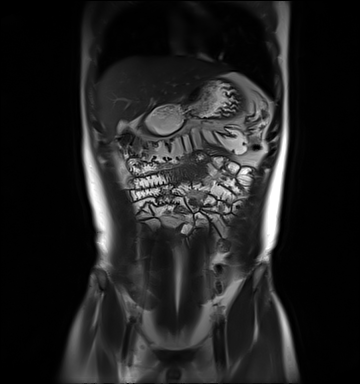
Coronal T2-weighted single-shot (HASTE) MR enterography.
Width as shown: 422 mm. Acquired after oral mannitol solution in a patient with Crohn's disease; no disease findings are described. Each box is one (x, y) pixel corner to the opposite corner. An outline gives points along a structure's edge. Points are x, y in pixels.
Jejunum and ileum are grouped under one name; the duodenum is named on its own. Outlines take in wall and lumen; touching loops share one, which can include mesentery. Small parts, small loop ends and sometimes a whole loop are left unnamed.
This slice shows the stomach on both sides of the midline, the small bowel on both sides of the midline, the transverse colon on both sides of the midline, the descending colon to the left of the midline and the sigmoid colon to the left of the midline.
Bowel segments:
- Stomach: outline 216,76 236,82 245,95 245,109 237,117 224,121 214,119 188,120 179,130 164,137 154,136 143,130 141,119 152,108 167,101 180,102 206,79
- Small bowel: outline 209,148 220,149 231,160 241,165 251,166 254,169 248,196 243,201 240,213 228,227 226,238 230,242 229,250 226,252 217,251 211,256 206,255 207,249 213,242 212,227 208,224 195,228 192,235 192,243 186,247 183,237 177,231 177,228 184,222 193,220 189,214 166,212 159,217 161,226 158,229 154,231 148,230 143,237 140,237 132,204 127,192 127,180 131,175 125,166 125,159 135,157 143,161 153,161 159,164 176,163 195,152, not counting the area inside outline 217,173 219,174 219,176 217,179 213,179 209,183 206,183 205,182 204,182 203,179 205,177 206,177 207,176 213,176 and outline 192,191 202,192 204,193 204,195 199,199 197,199 195,197 191,197 188,195; box (130, 287) to (145, 302)
- Transverse colon: outline 228,124 241,125 248,144 248,148 244,154 235,155 220,148 209,147 195,151 176,162 159,163 153,160 143,160 135,156 124,158 115,144 116,137 125,128 129,128 143,139 156,141 187,132 192,127 205,127 222,132 224,126; outline 248,88 257,91 269,104 270,110 267,108 256,119 245,125 244,114 246,113
- Descending colon: outline 267,109 269,110 269,120 267,125 261,131 263,148 253,151 246,136 245,129
- Sigmoid colon: box (213, 263) to (231, 296)